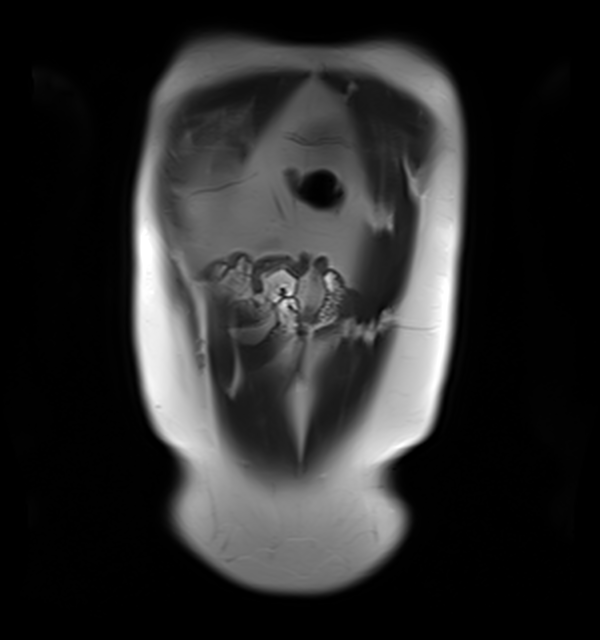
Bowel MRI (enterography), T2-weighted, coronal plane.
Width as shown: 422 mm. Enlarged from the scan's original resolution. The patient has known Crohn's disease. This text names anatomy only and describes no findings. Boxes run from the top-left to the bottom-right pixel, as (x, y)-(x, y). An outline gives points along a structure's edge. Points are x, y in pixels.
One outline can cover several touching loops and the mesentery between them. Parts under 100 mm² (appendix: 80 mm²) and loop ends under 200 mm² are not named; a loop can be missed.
This slice shows the small intestine on both sides and the transverse colon.
The small intestine is seen at outline (236, 252) (247, 254) (252, 262) (268, 256) (289, 256) (295, 260) (300, 254) (307, 254) (309, 267) (297, 280) (295, 297) (301, 306) (301, 319) (308, 324) (314, 321) (326, 295) (322, 278) (314, 269) (314, 260) (325, 256) (329, 267) (339, 272) (347, 288) (341, 304) (341, 317) (309, 337) (290, 337) (281, 345) (266, 341) (268, 332) (276, 323) (273, 305) (263, 323) (238, 325) (230, 313) (230, 306) (236, 296) (250, 289) (250, 284) (239, 279) (216, 281) (208, 275) (214, 262) (227, 260).
Transverse colon: box (286, 168)-(345, 211).